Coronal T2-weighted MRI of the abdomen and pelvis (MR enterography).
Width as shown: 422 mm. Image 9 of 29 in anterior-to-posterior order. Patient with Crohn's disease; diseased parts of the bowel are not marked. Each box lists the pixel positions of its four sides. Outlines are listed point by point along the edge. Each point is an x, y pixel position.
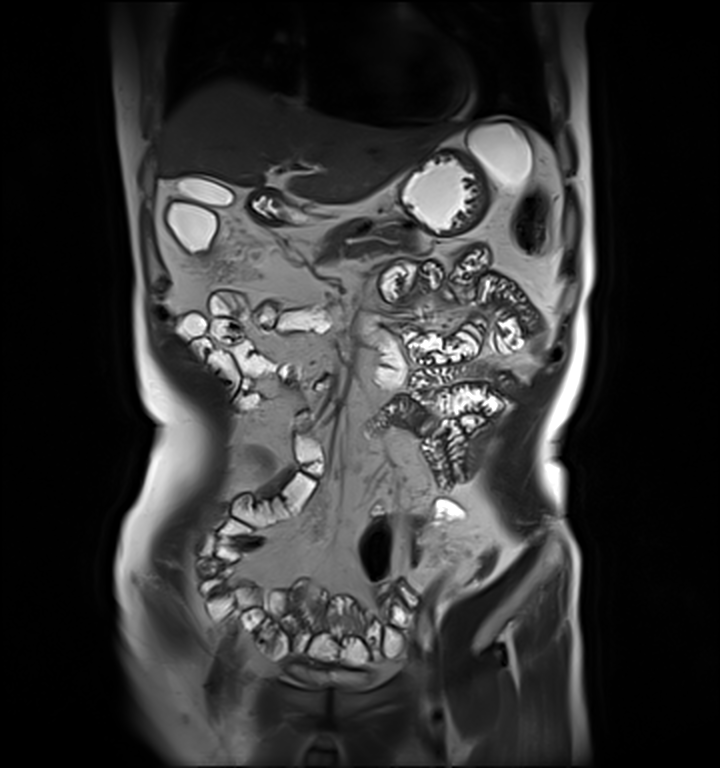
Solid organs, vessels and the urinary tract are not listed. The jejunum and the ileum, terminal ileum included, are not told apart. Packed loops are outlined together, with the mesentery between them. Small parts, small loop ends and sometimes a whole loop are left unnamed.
Seen on this image: the stomach on both sides of the midline, the duodenum, the small intestine on both sides of the midline, the transverse colon on both sides of the midline, the descending colon on the patient's left and the sigmoid colon.
Stomach, 2 separate parts: outline (264, 186) (283, 190) (289, 201) (302, 210) (333, 217) (316, 219) (297, 227) (258, 225) (244, 213) (244, 198) (250, 190); box left=396, top=148, right=489, bottom=235.
The duodenum occupies box left=376, top=256, right=421, bottom=303.
The small intestine lies in 4 separate regions: outline (218, 288) (243, 292) (252, 312) (268, 298) (280, 306) (317, 304) (320, 310) (329, 312) (329, 331) (323, 335) (313, 331) (262, 333) (251, 319) (239, 324) (239, 331) (272, 364) (303, 366) (303, 379) (297, 387) (282, 385) (277, 377) (258, 377) (249, 389) (263, 394) (261, 403) (243, 411) (234, 407) (234, 398) (228, 397) (230, 382) (204, 365) (188, 342) (176, 333) (176, 324) (184, 312) (199, 312) (208, 320) (214, 317) (208, 309) (208, 296); outline (302, 408) (315, 412) (313, 439) (323, 450) (323, 477) (313, 499) (283, 525) (252, 531) (263, 536) (265, 543) (247, 555) (240, 551) (241, 559) (233, 564) (233, 571) (221, 585) (231, 590) (236, 584) (247, 582) (258, 590) (267, 590) (272, 586) (293, 586) (296, 578) (309, 578) (318, 588) (327, 588) (332, 596) (351, 592) (374, 620) (381, 620) (386, 606) (380, 603) (378, 586) (409, 578) (423, 601) (413, 627) (407, 630) (405, 661) (324, 663) (303, 653) (270, 661) (260, 655) (255, 633) (241, 623) (210, 619) (202, 611) (202, 606) (212, 600) (200, 595) (198, 544) (240, 492) (271, 498) (298, 471) (292, 426) (296, 412); outline (418, 300) (433, 300) (433, 309) (392, 325) (392, 330) (401, 334) (417, 328) (447, 338) (454, 328) (468, 321) (472, 312) (479, 312) (487, 320) (483, 351) (459, 365) (481, 366) (486, 372) (509, 368) (515, 374) (515, 381) (505, 392) (515, 400) (513, 413) (491, 424) (491, 437) (481, 465) (469, 481) (460, 481) (449, 491) (432, 479) (432, 470) (422, 453) (422, 440) (417, 435) (398, 427) (384, 429) (371, 439) (364, 437) (368, 420) (380, 413) (392, 394) (412, 393) (410, 378) (418, 366) (408, 357) (405, 383) (395, 389) (380, 389) (374, 383) (380, 356) (354, 329) (356, 310) (391, 314); outline (470, 244) (487, 244) (493, 252) (491, 269) (513, 278) (541, 310) (543, 327) (511, 353) (488, 345) (490, 330) (500, 321) (494, 308) (503, 303) (491, 299) (485, 307) (479, 303) (464, 305) (459, 299) (448, 303) (441, 291) (430, 291) (430, 282) (420, 275) (420, 258) (437, 258) (447, 274) (454, 269) (454, 258).
The transverse colon lies in 2 separate regions: box left=164, top=198, right=219, bottom=257; outline (526, 140) (535, 148) (531, 183) (523, 193) (502, 195) (488, 183) (482, 166) (515, 150).
The descending colon appears in 2 parts: outline (492, 118) (515, 120) (527, 132) (527, 139) (515, 149) (480, 163) (464, 151) (464, 132) (470, 124); box left=508, top=184, right=551, bottom=257.
The sigmoid colon appears in 3 parts: box left=358, top=514, right=395, bottom=583; outline (436, 494) (445, 494) (463, 506) (465, 519) (446, 521) (441, 525) (428, 525) (424, 521) (419, 543) (425, 546) (425, 555) (421, 565) (414, 569) (410, 567) (408, 547) (408, 536) (412, 533) (412, 514) (408, 508) (417, 506) (425, 510); outline (490, 544) (499, 548) (499, 561) (493, 573) (481, 581) (478, 579) (471, 585) (464, 585) (462, 580) (472, 573) (478, 565) (478, 556).